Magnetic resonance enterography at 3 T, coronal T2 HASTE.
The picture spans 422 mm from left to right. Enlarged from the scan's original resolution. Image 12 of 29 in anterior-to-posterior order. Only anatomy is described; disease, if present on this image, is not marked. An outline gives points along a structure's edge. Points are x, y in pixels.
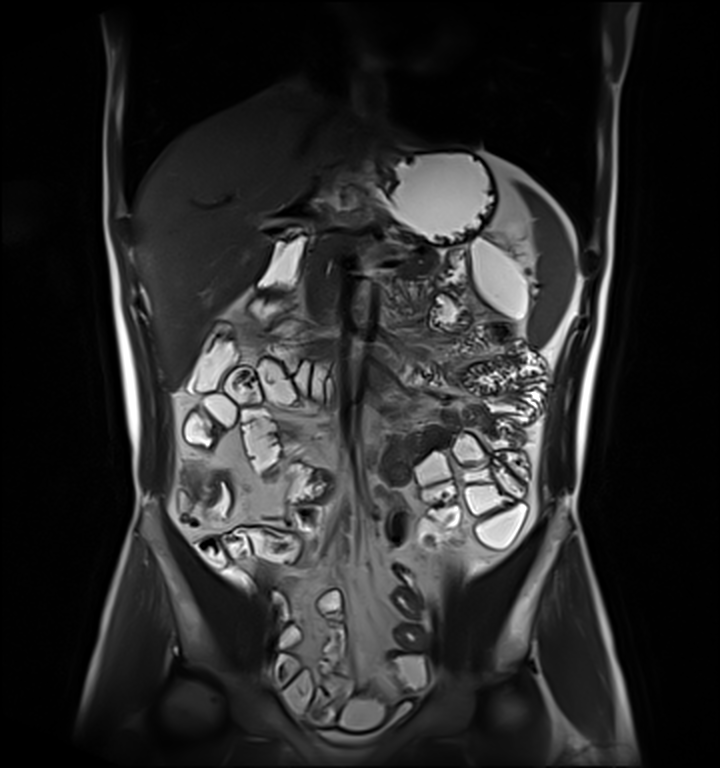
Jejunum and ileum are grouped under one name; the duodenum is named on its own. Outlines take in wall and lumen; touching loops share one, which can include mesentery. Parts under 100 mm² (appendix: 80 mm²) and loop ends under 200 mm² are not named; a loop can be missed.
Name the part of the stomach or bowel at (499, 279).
Descending colon.
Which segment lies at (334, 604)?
Small intestine (jejunum and ileum).
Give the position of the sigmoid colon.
Outline (390, 562) (403, 564) (419, 578) (425, 590) (425, 609) (421, 619) (408, 619) (392, 605) (390, 592) (396, 584) (392, 583) (394, 574) (386, 567); outline (402, 622) (415, 622) (425, 630) (425, 645) (419, 653) (402, 649) (392, 639) (392, 630).
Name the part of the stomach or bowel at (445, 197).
Stomach.
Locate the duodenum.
Outline (300, 232) (309, 234) (309, 247) (297, 285) (284, 287) (262, 281) (260, 274) (272, 244) (278, 238); outline (300, 356) (329, 356) (337, 362) (339, 387) (333, 409) (320, 409) (296, 393) (290, 364); outline (392, 276) (419, 280) (421, 284) (419, 295) (405, 307) (388, 307) (382, 301) (384, 282).
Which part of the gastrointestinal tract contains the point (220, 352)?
Transverse colon.
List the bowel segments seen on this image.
The slice passes through the stomach on both sides of the midline, the duodenum on both sides of the midline, the small intestine (jejunum and ileum) on both sides of the midline, the cecum on the patient's right, the transverse colon on the patient's right, the descending colon on the patient's left and the sigmoid colon on the patient's left.